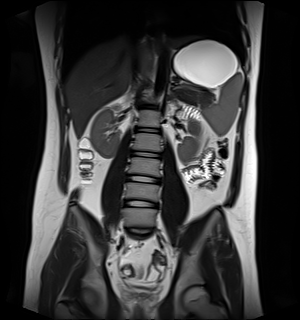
Magnetic resonance enterography at 3 T, coronal T2 HASTE.
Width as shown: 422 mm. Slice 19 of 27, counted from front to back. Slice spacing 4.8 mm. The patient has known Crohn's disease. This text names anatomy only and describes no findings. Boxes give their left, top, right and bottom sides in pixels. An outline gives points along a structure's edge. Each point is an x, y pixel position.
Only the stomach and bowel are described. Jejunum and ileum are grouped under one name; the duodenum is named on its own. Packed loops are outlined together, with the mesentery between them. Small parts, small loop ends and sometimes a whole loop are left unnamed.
The slice passes through the stomach on the patient's left, the small intestine on the patient's left, the ascending colon on the patient's right, the descending colon on the patient's left, the sigmoid colon and the rectum.
Stomach: box left=172, top=38, right=239, bottom=88.
The small intestine lies in 2 separate regions: box left=174, top=105, right=201, bottom=121; outline (205, 146) (212, 147) (214, 149) (215, 155) (222, 161) (220, 163) (220, 167) (225, 171) (224, 174) (221, 177) (217, 172) (213, 171) (208, 179) (187, 183) (181, 174) (181, 170) (192, 164) (194, 160) (200, 155).
The ascending colon occupies box left=77, top=137, right=93, bottom=183.
The descending colon lies in 2 separate regions: outline (213, 172) (217, 173) (220, 176) (219, 180) (216, 183) (216, 188) (213, 190) (199, 188) (198, 184) (208, 180); box left=217, top=138, right=228, bottom=159.
Sigmoid colon, 2 separate parts: box left=119, top=264, right=142, bottom=278; outline (155, 249) (165, 255) (167, 259) (167, 264) (157, 266) (157, 268) (161, 273) (156, 282) (147, 283) (145, 282) (147, 269) (151, 262) (152, 254).
The rectum is seen at box left=133, top=305, right=143, bottom=319.